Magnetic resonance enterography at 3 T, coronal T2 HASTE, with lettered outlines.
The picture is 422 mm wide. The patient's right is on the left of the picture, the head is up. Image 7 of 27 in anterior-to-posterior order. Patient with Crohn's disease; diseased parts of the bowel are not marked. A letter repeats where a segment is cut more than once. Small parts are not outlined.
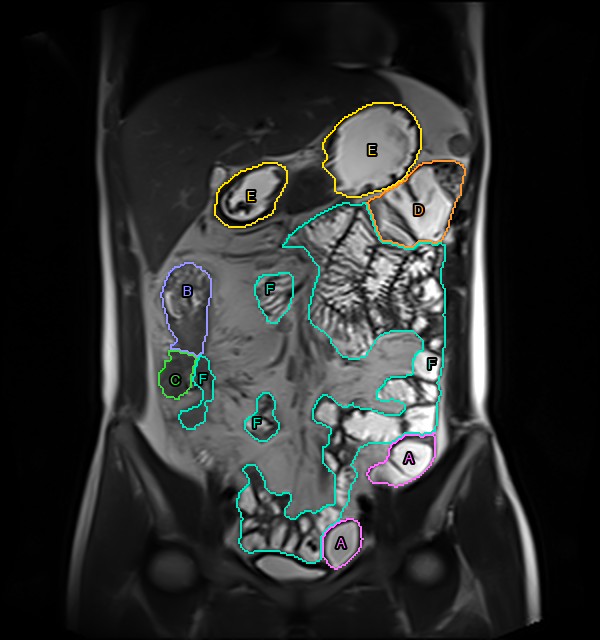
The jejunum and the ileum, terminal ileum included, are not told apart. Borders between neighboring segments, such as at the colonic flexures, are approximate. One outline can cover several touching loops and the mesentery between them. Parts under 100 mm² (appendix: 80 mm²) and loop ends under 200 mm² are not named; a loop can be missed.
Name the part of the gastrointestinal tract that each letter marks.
A: sigmoid colon
B: ascending colon
C: cecum
D: transverse colon
E: stomach
F: jejunum/ileum